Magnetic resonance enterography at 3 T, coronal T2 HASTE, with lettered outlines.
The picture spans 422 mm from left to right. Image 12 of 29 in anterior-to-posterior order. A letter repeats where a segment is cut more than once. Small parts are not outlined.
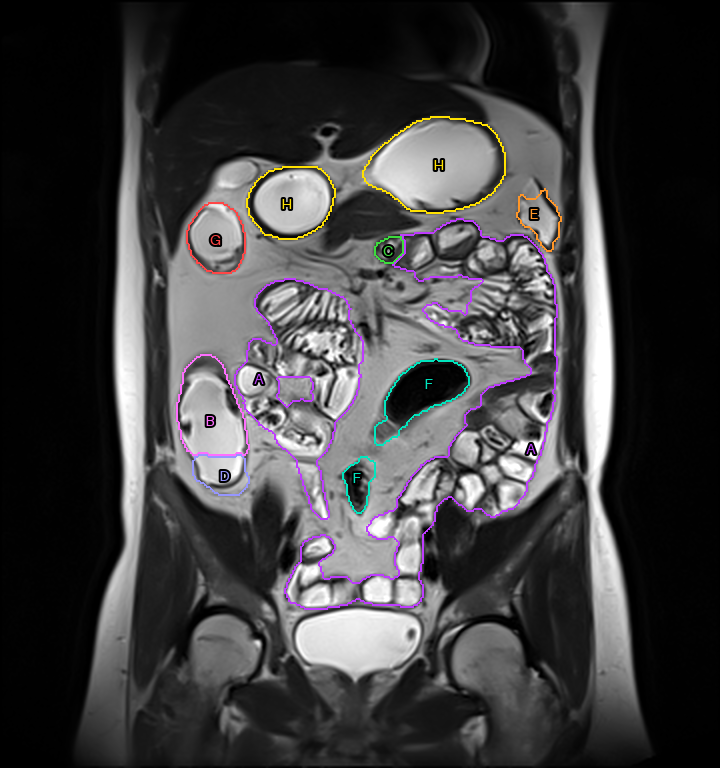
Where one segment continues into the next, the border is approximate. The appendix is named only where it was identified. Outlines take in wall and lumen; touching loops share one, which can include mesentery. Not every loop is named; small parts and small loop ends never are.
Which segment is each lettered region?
A: small bowel
B: ascending colon
C: duodenum
D: cecum
E: descending colon
F: sigmoid colon
G: transverse colon
H: stomach